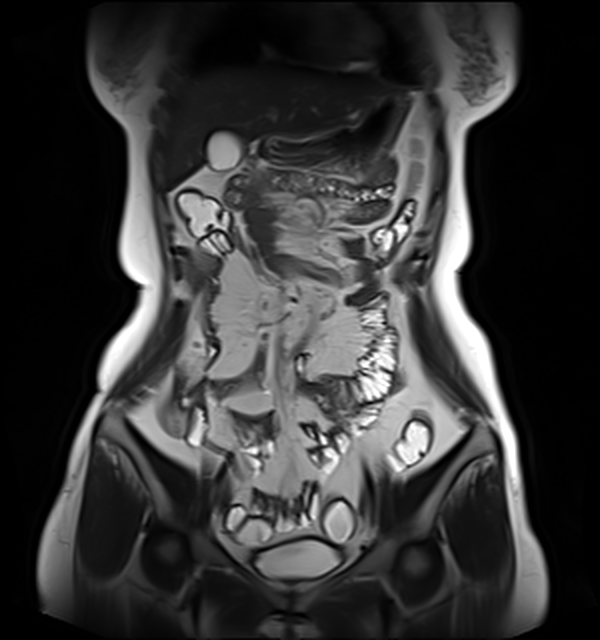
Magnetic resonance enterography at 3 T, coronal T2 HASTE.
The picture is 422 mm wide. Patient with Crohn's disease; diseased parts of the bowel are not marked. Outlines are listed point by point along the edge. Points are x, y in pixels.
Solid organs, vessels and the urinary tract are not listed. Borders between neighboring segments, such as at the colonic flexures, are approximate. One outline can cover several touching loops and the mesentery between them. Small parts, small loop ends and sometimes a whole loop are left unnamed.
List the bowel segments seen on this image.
Seen on this image: the stomach, the small intestine on both sides of the midline, the appendix to the right of the midline, the cecum to the right of the midline, the transverse colon on both sides of the midline and the sigmoid colon to the left of the midline.
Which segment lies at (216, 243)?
Small intestine.
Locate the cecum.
Outline 174,382 183,390 181,409 187,414 187,429 181,439 172,437 156,419 156,410 172,397.
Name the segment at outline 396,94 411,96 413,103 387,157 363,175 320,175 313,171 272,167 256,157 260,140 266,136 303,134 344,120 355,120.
Stomach.
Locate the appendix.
Outline 206,438 210,442 215,442 218,446 221,446 226,452 229,452 229,457 218,457 215,453 200,447 200,444.
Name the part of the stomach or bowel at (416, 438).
Sigmoid colon.
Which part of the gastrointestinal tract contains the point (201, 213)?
Transverse colon.